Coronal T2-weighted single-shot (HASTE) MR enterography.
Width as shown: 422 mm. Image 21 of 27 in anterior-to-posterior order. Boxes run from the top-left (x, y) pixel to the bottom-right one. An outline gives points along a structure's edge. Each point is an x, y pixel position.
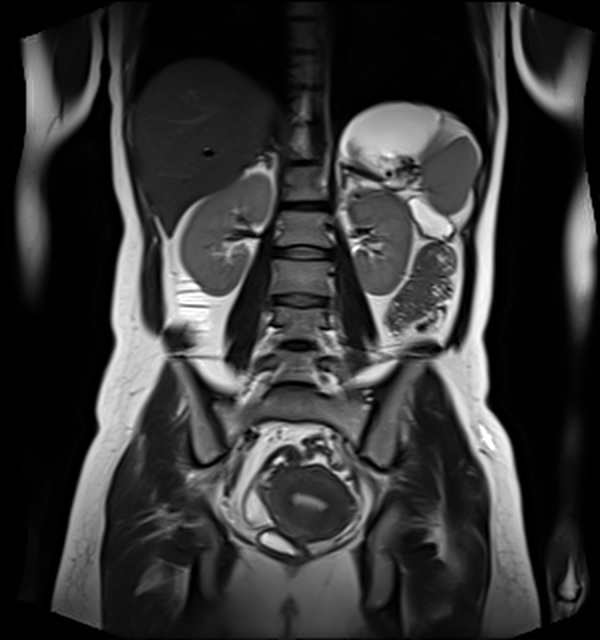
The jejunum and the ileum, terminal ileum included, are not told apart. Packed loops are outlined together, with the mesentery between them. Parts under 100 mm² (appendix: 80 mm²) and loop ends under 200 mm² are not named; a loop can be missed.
The stomach is seen at box (338, 100) to (443, 171).
The small bowel is seen at outline 428,242 453,242 459,250 455,299 449,305 440,305 431,321 423,325 412,323 394,339 384,325 384,314 390,300 408,279 416,252.
The ascending colon is seen at box (176, 274) to (209, 333).
The descending colon lies in 2 separate regions: box (406, 194) to (455, 241); outline 440,306 447,306 447,317 445,318 445,321 441,325 438,325 437,329 434,329 425,335 416,333 414,326 423,326 424,324 431,322 434,314 438,311.
The sigmoid colon is seen at outline 306,436 323,436 333,452 333,461 341,464 341,467 336,469 327,461 318,463 313,457 286,465 294,457 294,450 302,449 300,442.
Rectum, 2 separate parts: outline 252,482 255,482 269,510 269,525 303,546 305,555 288,557 256,541 260,530 250,527 242,517 242,498; box (266, 446) to (295, 467).